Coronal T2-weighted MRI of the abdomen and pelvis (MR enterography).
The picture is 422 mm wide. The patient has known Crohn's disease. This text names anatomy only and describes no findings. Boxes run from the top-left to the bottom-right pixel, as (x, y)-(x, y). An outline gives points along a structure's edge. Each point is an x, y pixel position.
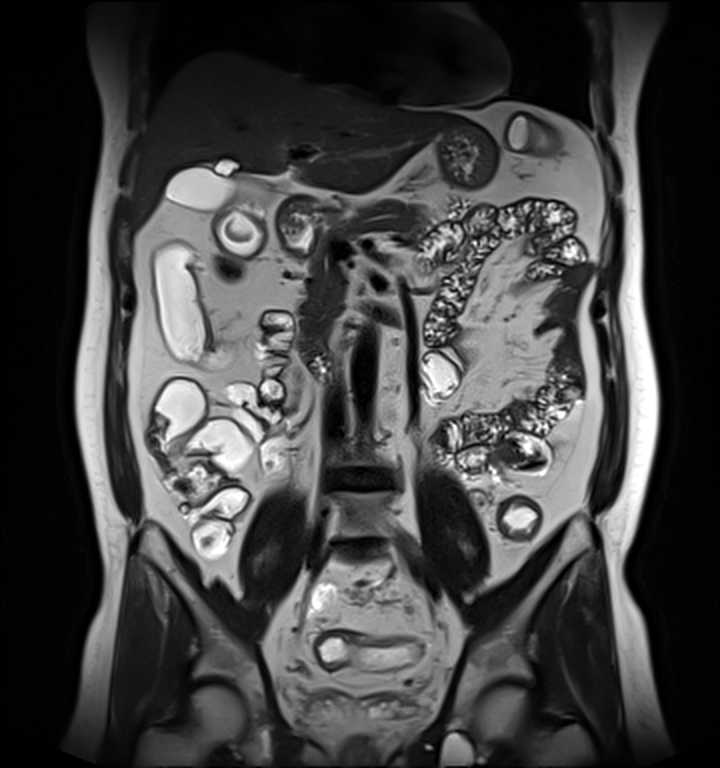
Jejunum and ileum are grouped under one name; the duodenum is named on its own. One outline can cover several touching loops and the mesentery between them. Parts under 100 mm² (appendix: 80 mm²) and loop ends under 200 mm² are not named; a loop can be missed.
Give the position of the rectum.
Box (340, 734)-(379, 767).
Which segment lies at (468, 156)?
Stomach.
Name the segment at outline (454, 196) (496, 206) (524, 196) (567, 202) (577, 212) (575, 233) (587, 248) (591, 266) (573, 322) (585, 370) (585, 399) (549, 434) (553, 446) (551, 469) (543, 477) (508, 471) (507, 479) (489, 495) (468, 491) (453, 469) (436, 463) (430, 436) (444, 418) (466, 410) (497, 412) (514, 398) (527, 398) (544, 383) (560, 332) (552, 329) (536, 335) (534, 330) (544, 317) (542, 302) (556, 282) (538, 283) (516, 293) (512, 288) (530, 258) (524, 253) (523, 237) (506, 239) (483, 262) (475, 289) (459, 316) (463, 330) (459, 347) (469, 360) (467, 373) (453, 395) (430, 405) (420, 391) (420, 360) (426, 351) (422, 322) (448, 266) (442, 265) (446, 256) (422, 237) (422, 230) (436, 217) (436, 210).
Small bowel.
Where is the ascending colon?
Box (146, 376)-(209, 457); box (212, 200)-(267, 281).
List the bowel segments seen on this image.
This slice shows the stomach on both sides of the midline, the duodenum on both sides of the midline, the small bowel on both sides of the midline, the cecum to the right of the midline, the ascending colon to the right of the midline, the transverse colon on both sides of the midline, the descending colon to the left of the midline, the sigmoid colon and the rectum.